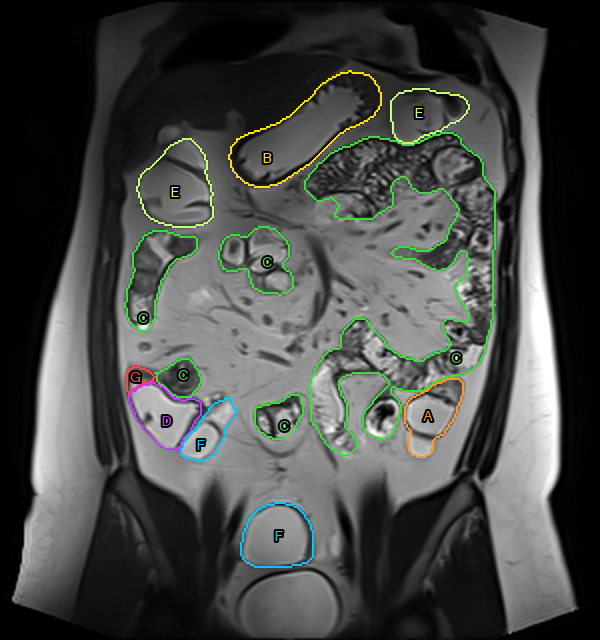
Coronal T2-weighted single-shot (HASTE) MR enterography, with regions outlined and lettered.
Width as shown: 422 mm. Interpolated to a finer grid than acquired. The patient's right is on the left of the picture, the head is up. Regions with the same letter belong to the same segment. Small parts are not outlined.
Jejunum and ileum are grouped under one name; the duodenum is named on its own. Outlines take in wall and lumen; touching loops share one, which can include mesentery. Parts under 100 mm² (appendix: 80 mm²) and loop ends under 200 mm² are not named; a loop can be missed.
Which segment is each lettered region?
A: descending colon
B: stomach
C: small intestine
D: cecum
E: transverse colon
F: sigmoid colon
G: ascending colon